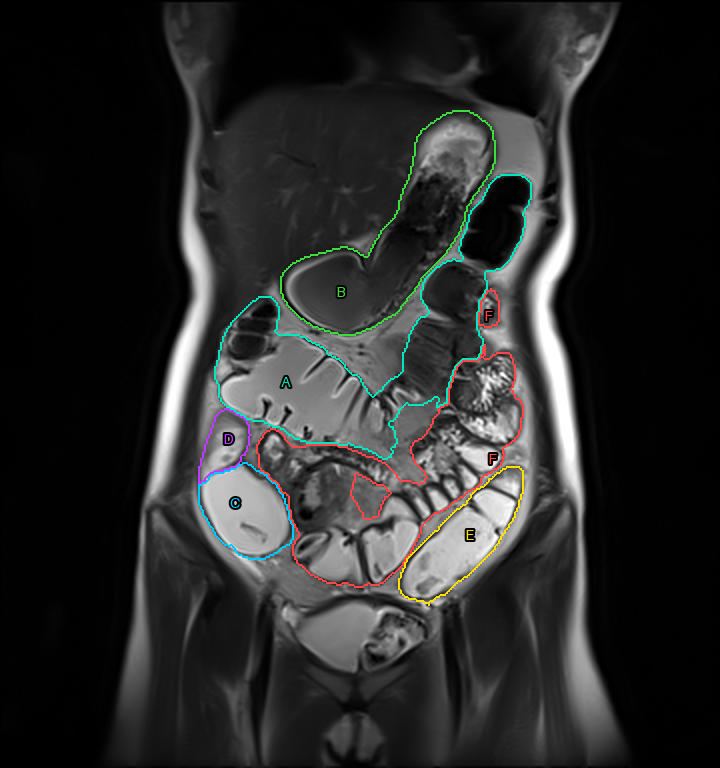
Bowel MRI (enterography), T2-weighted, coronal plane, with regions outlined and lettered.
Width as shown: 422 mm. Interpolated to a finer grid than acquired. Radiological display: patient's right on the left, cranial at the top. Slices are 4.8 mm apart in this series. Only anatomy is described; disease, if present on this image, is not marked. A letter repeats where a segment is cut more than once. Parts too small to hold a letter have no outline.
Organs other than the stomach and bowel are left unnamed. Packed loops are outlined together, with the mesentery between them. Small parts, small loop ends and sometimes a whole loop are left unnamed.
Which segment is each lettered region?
A: transverse colon
B: stomach
C: cecum
D: ascending colon
E: sigmoid colon
F: small bowel